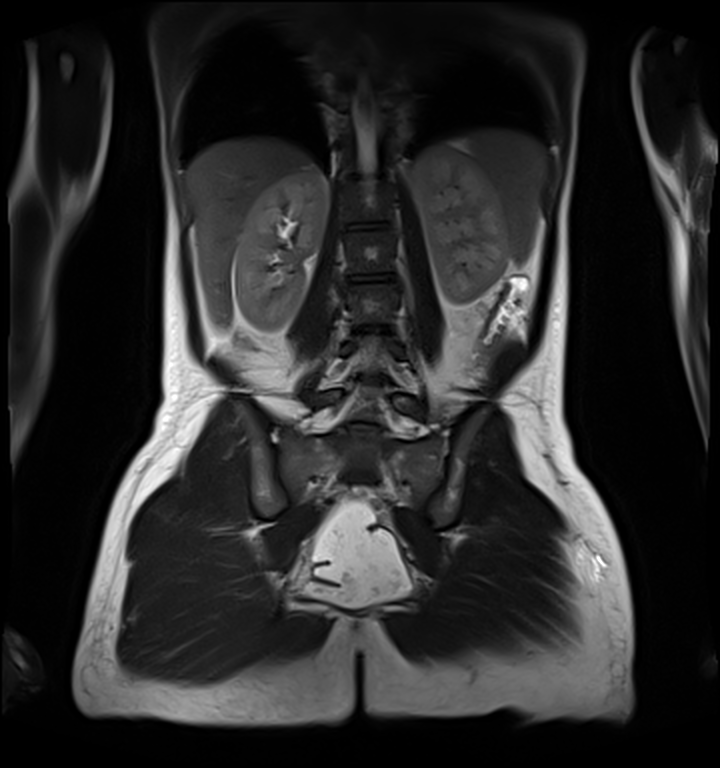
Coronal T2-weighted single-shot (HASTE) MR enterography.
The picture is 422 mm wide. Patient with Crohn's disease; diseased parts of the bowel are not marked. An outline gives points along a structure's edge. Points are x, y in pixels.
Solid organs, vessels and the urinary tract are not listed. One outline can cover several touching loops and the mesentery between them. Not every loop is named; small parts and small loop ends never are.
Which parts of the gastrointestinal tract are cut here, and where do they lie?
The slice passes through the descending colon to the left of the midline, the sigmoid colon and the rectum.
The descending colon lies at outline (510, 274) (525, 274) (529, 278) (523, 329) (482, 353) (478, 334) (502, 282).
The sigmoid colon lies at outline (348, 494) (365, 494) (379, 510) (381, 521) (363, 527) (346, 527) (329, 535) (314, 535) (326, 512).
The rectum lies at outline (372, 524) (383, 524) (397, 536) (413, 582) (411, 593) (401, 601) (357, 611) (344, 611) (304, 595) (302, 586) (310, 577) (312, 538).